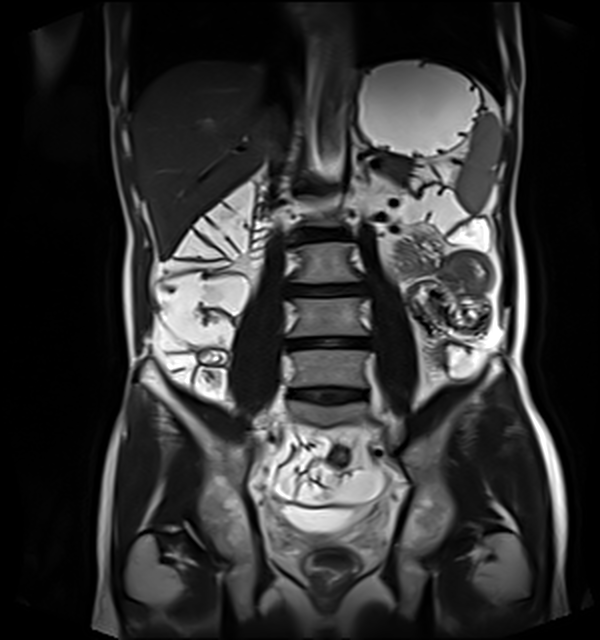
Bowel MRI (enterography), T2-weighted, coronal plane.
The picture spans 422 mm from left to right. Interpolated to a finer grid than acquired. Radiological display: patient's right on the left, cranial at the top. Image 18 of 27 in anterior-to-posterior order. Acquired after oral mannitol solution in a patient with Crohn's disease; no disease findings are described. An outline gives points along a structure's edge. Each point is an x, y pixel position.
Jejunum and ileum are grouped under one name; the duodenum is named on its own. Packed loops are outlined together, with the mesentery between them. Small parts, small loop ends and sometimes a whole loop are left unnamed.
The slice passes through the stomach to the left of the midline, the duodenum to the right of the midline, the small intestine on both sides of the midline, the cecum to the right of the midline, the ascending colon to the right of the midline, the descending colon to the left of the midline, the sigmoid colon and the rectum.
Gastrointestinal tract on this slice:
- Stomach: outline 398,58 447,64 465,72 481,88 483,109 477,123 467,139 453,151 433,159 408,159 372,149 358,137 354,129 354,94 360,76 374,64
- Duodenum: outline 256,174 263,174 269,182 267,207 273,216 273,229 265,246 265,257 259,265 254,265 246,257 250,251 250,232 254,227 254,212 258,203 258,188 254,181
- Small intestine: outline 208,348 225,348 229,352 227,393 231,405 227,409 222,409 209,397 180,387 166,371 164,356 168,352 203,354; outline 286,432 305,434 310,440 318,434 327,436 333,445 325,461 336,470 354,466 379,466 387,470 391,474 387,493 365,505 304,507 297,501 284,499 270,483 270,468 276,452 284,445; outline 406,234 443,238 446,244 479,254 491,264 491,321 487,333 475,341 448,339 443,363 426,357 424,332 410,317 392,269 392,248 396,240
- Cecum: outline 208,308 221,310 233,326 233,343 229,351 213,343 203,353 168,351 165,355 158,355 152,349 152,322 156,318 168,328 185,328 201,322 208,315
- Ascending colon: outline 248,180 257,188 249,251 232,261 229,269 241,272 249,280 251,293 243,313 237,318 235,339 230,318 221,309 213,307 208,307 207,315 197,323 185,327 164,325 156,317 158,304 154,286 158,281 158,264 172,255 186,230 204,215 208,206 231,194 236,184
- Descending colon: outline 430,162 455,162 461,168 455,193 466,210 487,216 493,240 489,259 446,243 427,223 419,227 406,227 402,223 402,196 412,168; outline 448,340 459,340 471,344 477,350 477,357 446,361 446,342
- Sigmoid colon: outline 334,444 341,444 349,450 349,463 341,469 332,467 326,461; outline 464,358 477,358 479,364 477,371 467,379 450,379 438,367 438,364
- Rectum: outline 318,548 347,548 357,552 361,558 359,573 352,575 343,587 335,591 314,587 302,573 302,562